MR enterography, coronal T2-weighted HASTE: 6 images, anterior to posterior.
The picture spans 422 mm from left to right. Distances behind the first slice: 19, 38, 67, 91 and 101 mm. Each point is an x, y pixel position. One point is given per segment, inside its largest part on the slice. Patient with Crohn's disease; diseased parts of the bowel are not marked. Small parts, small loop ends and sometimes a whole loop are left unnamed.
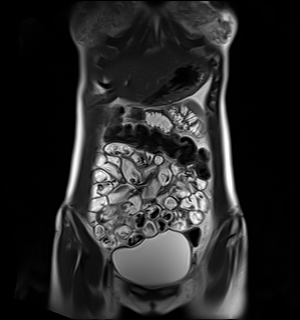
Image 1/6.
Stomach (190, 77), small intestine (jejunum and ileum) (95, 206), transverse colon (141, 136), sigmoid colon (193, 235).
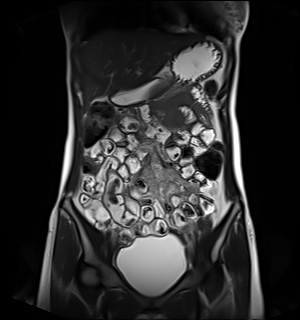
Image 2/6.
Stomach (200, 60), small intestine (jejunum and ileum) (210, 209), cecum (89, 167), ascending colon (98, 121), transverse colon (209, 163), descending colon (211, 86), sigmoid colon (203, 224).
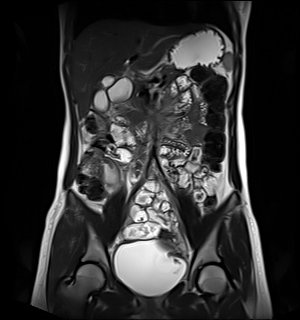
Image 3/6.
Stomach (206, 47), duodenum (121, 90), small intestine (jejunum and ileum) (164, 150), cecum (89, 179), ascending colon (94, 141), transverse colon (214, 148), descending colon (206, 77), sigmoid colon (210, 203).
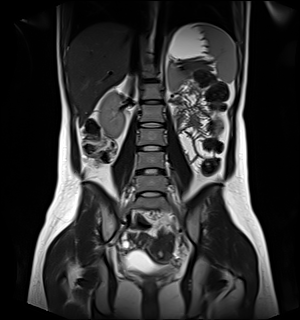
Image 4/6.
Stomach (188, 41), duodenum (121, 88), small intestine (jejunum and ileum) (191, 152), ascending colon (96, 145), descending colon (219, 93), sigmoid colon (144, 240), rectum (150, 286).
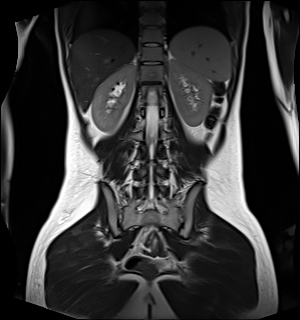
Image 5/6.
Descending colon (212, 118), sigmoid colon (158, 250), rectum (141, 264).
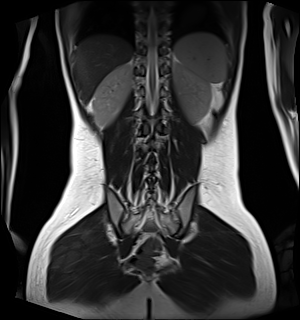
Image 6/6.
Rectum (152, 247).
In order along the tract: stomach on images 1, 2, 3 and 4; duodenum on images 3 and 4; small intestine (jejunum and ileum) on images 1, 2, 3 and 4; cecum on images 2 and 3; ascending colon on images 2, 3 and 4; transverse colon on images 1, 2 and 3; descending colon on images 2, 3, 4 and 5; sigmoid colon on images 1, 2, 3, 4 and 5; rectum on images 4, 5 and 6.